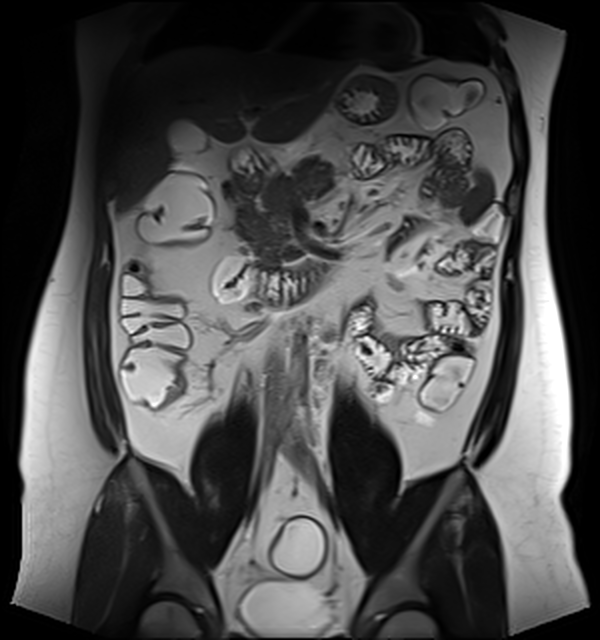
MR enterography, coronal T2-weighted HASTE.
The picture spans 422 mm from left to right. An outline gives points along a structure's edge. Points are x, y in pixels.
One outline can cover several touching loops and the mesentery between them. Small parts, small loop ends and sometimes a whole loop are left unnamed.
The stomach lies in 2 separate regions: outline 304,134 311,134 311,149 299,161 270,175 255,193 240,191 230,181 226,160 234,148 242,144 277,146; outline 362,72 383,76 399,90 395,113 375,125 348,121 338,113 334,103 338,90 352,76.
The duodenum lies at outline 308,258 327,262 331,269 321,287 303,303 276,309 250,295 252,282 244,273 246,264 255,262 264,268 287,268.
Small bowel, 3 separate parts: outline 226,256 237,256 243,260 243,275 249,284 249,295 241,301 222,305 210,293 210,274 216,264; outline 452,126 463,128 469,134 473,142 473,165 491,172 495,199 505,212 505,229 491,278 493,301 489,323 475,339 450,339 447,351 431,362 427,375 398,387 391,401 378,405 368,397 370,378 356,359 352,340 344,331 348,310 360,298 373,296 377,304 376,336 391,334 401,338 425,334 422,302 461,300 466,284 472,279 471,273 448,277 434,271 434,262 454,244 469,238 470,230 460,223 455,211 418,195 427,165 396,165 373,179 356,179 350,171 350,150 360,142 377,144 390,134 429,136 440,128; outline 404,218 413,220 413,233 399,245 388,249 390,236 402,225.
Ascending colon, 2 separate parts: outline 132,258 149,268 149,281 158,294 175,294 185,300 187,313 183,321 193,334 193,343 181,368 181,375 185,378 181,397 159,411 150,411 128,401 118,379 118,362 128,347 128,334 118,323 118,276 122,266; outline 142,208 154,212 167,210 198,218 213,218 211,235 207,241 193,247 148,245 136,235 134,229 136,216.
Transverse colon, 2 separate parts: outline 172,170 189,170 203,176 207,189 215,198 217,215 198,217 167,209 144,209 142,206 150,190; outline 424,72 456,78 477,76 485,82 487,93 479,105 463,115 450,119 437,131 426,131 412,119 406,103 408,84.
The descending colon is seen at outline 454,340 463,340 473,352 475,369 471,379 451,407 436,413 429,425 420,423 416,419 416,414 422,409 418,403 418,390 428,377 432,362 445,354.
The sigmoid colon occupies outline 300,514 315,518 327,532 325,565 309,579 292,579 278,573 268,563 266,555 278,528 290,516.